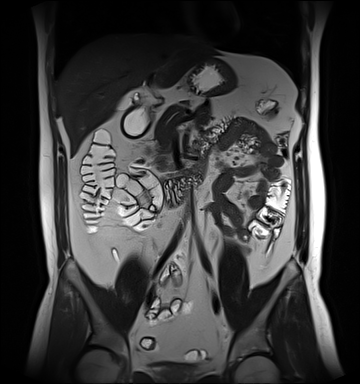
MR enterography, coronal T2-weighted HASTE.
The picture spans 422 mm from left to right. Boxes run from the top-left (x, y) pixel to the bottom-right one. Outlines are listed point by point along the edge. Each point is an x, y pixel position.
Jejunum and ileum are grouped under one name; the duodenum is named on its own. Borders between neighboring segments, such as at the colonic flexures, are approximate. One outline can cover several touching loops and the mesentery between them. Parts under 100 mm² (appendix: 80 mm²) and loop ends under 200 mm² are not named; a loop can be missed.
Stomach, 2 separate parts: box (120, 104) to (153, 139); box (187, 58) to (237, 95).
The duodenum occupies outline 215,126 223,129 223,131 211,145 206,156 206,171 203,181 193,188 186,196 176,199 173,195 168,200 164,193 161,179 179,176 198,162 200,155 193,148 192,141 201,131.
The jejunum/ileum appears in 4 parts: box (112, 157) to (165, 232); outline 156,296 160,298 162,306 167,305 173,298 178,297 184,301 191,301 192,308 186,314 180,312 169,319 160,320 154,325 151,325 145,317 145,312; box (159, 255) to (183, 287); outline 227,116 240,116 252,120 268,133 284,159 283,164 279,168 281,175 289,178 292,182 291,193 282,223 273,227 270,234 263,239 252,237 247,242 243,242 234,234 224,234 216,223 212,213 207,209 207,206 214,200 211,186 220,173 220,170 216,165 218,162 220,161 235,168 254,164 261,159 256,154 244,153 234,144 222,151 216,148 215,146 219,137 224,131 224,129 217,124 223,117, not counting the area inside outline 257,172 259,172 263,177 257,180 254,193 246,199 247,206 253,212 249,219 244,223 244,212 228,198 226,193 233,185 236,177 245,178 and outline 222,215 225,216 227,218 227,219 229,221 229,224 224,222 223,218 222,217.
The ascending colon is seen at box (79, 130) to (116, 233).
Descending colon, 3 separate parts: box (255, 97) to (279, 118); outline 281,224 282,224 281,231 278,237 274,241 271,254 267,257 265,254 268,243 272,235 272,230; outline 284,131 289,131 288,159 286,160 282,156 280,148 275,141 277,134.
The sigmoid colon appears in 2 parts: box (139, 336) to (156, 350); box (184, 349) to (207, 363).